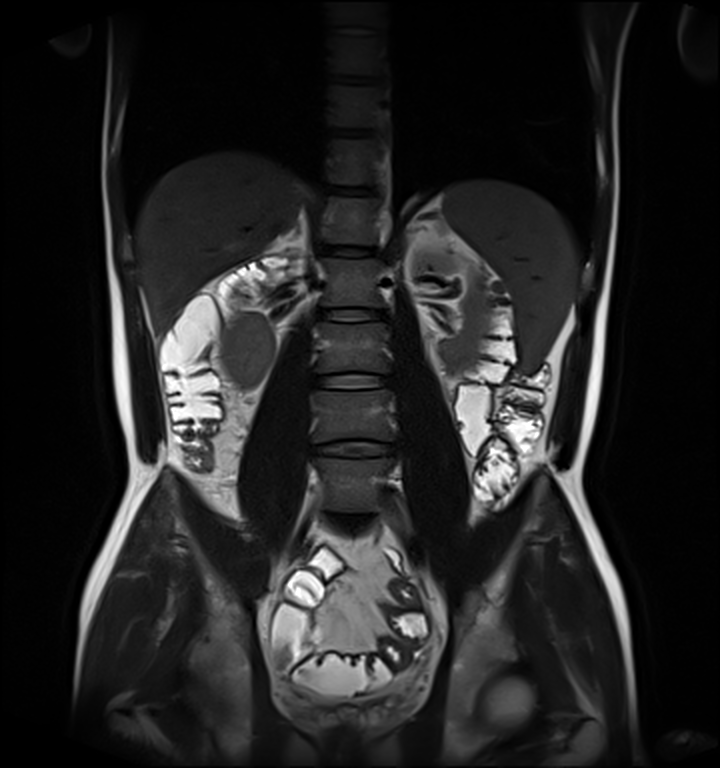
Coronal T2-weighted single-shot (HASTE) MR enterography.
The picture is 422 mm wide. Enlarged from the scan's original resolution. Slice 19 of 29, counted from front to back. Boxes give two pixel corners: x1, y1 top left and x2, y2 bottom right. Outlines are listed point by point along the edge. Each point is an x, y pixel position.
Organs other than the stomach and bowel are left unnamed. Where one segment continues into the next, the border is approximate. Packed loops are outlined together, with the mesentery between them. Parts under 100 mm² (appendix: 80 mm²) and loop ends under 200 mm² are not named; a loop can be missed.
The slice passes through the duodenum to the right of the midline, the small intestine on both sides of the midline, the cecum to the right of the midline, the ascending colon to the right of the midline, the descending colon to the left of the midline, the sigmoid colon and the rectum.
{"duodenum": "outline 272,252 293,254 289,275 266,287 259,305 238,311 226,321 214,291 218,280 236,266", "small intestine": "outline 320,544 331,546 343,556 347,569 331,580 325,599 313,612 317,649 375,652 397,674 381,689 357,697 326,697 294,683 278,665 268,641 270,616 280,601 286,576 303,566; outline 540,362 549,364 551,370 541,437 527,455 521,456 521,469 513,487 495,501 480,501 474,495 474,470 478,469 484,444 496,435 496,392 518,366 535,368", "cecum": "outline 184,446 186,448 199,448 201,446 201,451 207,458 211,471 209,473 194,473 190,471 184,465 184,452 182,451", "ascending colon": "box x1=158 y1=292 x2=225 y2=469", "descending colon": "outline 496,304 511,306 517,363 493,392 493,431 477,455 470,457 452,413 452,396 464,370 480,357 478,344 486,329 486,318", "sigmoid colon": "box x1=376 y1=576 x2=431 y2=673", "rectum": "box x1=326 y1=724 x2=359 y2=753"}